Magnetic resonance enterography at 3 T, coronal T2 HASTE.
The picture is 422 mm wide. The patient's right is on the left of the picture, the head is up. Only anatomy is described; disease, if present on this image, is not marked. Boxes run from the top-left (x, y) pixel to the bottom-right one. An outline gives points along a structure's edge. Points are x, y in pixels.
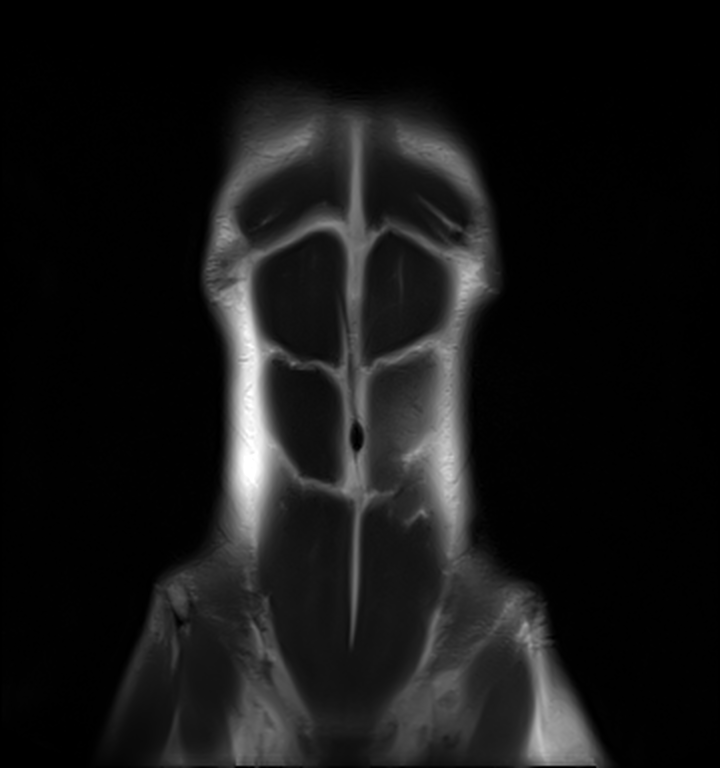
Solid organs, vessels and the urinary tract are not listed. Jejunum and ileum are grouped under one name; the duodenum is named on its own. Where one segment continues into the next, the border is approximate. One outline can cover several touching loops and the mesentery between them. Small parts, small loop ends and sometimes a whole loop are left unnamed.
None of the segments from stomach to rectum is seen here.